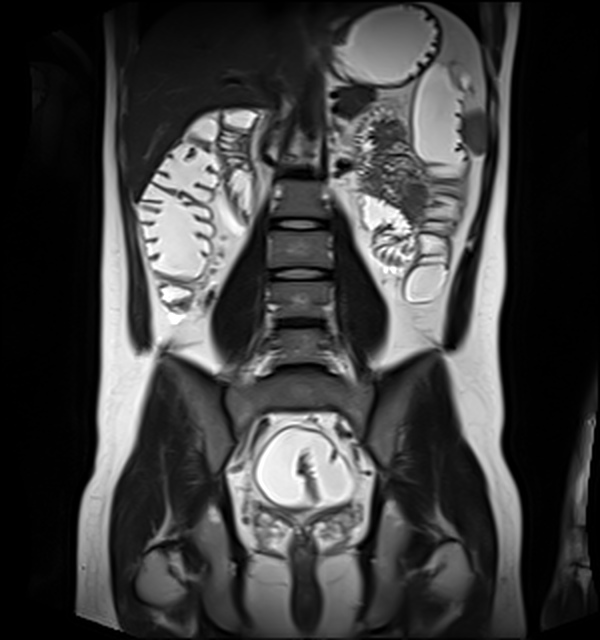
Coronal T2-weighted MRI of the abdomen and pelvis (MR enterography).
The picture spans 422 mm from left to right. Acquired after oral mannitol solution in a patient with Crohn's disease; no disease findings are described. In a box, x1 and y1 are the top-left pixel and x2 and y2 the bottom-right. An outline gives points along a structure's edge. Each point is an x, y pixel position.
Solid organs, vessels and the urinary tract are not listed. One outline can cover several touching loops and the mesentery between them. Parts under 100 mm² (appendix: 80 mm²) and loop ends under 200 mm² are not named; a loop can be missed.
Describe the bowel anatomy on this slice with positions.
Seen on this image: the stomach, the duodenum to the right of the midline, the small intestine to the left of the midline, the cecum to the right of the midline, the ascending colon to the right of the midline, the transverse colon to the right of the midline, the descending colon to the left of the midline, the sigmoid colon and the rectum.
The stomach is seen at box x1=328 y1=2 x2=443 y2=89.
The duodenum is seen at box x1=216 y1=106 x2=259 y2=223.
The small intestine is seen at box x1=350 y1=102 x2=429 y2=273.
The cecum occupies box x1=158 y1=282 x2=195 y2=323.
The ascending colon is seen at box x1=136 y1=134 x2=223 y2=283.
The transverse colon occupies outline 206,112 219,112 215,145 208,145 184,133 192,120.
The descending colon is seen at outline 434,62 446,66 463,62 475,80 473,89 461,90 461,135 469,156 469,169 463,186 463,215 451,236 453,253 445,291 429,305 410,305 402,299 400,288 406,270 418,255 416,232 424,208 430,201 430,182 410,141 410,106 416,82.
Sigmoid colon: outline 294,424 323,432 335,444 337,453 345,458 353,478 353,493 347,501 333,505 316,501 308,474 295,463 256,465 264,444 280,428.
The rectum is seen at box x1=254 y1=464 x2=315 y2=511.